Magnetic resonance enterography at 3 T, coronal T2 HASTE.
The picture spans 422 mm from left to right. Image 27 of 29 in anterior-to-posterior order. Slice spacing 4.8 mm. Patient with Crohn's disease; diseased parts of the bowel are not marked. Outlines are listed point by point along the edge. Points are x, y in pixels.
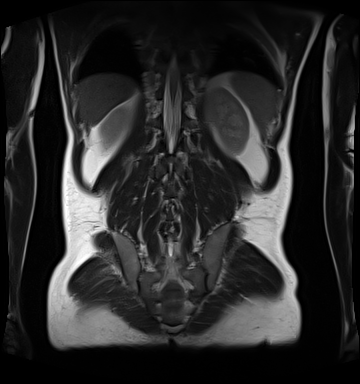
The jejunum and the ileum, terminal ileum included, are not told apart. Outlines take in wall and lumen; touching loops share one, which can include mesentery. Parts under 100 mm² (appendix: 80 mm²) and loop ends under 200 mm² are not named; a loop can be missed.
This image shows no part of the stomach, small intestine, colon or rectum.